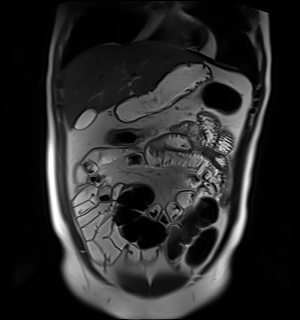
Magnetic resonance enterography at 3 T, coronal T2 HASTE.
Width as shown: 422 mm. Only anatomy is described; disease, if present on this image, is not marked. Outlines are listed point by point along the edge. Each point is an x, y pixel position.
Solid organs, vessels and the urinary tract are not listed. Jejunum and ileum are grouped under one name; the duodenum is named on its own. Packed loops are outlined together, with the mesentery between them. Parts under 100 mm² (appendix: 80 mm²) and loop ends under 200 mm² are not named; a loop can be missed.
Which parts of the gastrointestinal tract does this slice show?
The slice passes through the stomach on both sides of the midline, the jejunum/ileum on both sides of the midline, the transverse colon on both sides of the midline and the sigmoid colon on both sides of the midline.
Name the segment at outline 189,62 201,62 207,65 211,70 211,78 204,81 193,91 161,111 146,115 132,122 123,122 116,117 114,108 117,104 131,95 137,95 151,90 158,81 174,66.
Stomach.
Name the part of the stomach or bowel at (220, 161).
Jejunum/ileum.
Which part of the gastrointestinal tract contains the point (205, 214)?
Sigmoid colon.
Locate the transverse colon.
Outline 116,127 135,128 147,133 154,130 158,130 150,137 148,137 143,142 134,143 129,147 125,147 111,145 104,142 104,138 107,132 110,129; outline 214,81 230,85 241,95 241,104 236,111 230,114 224,114 219,110 212,107 207,107 204,104 201,97 201,90 206,84.